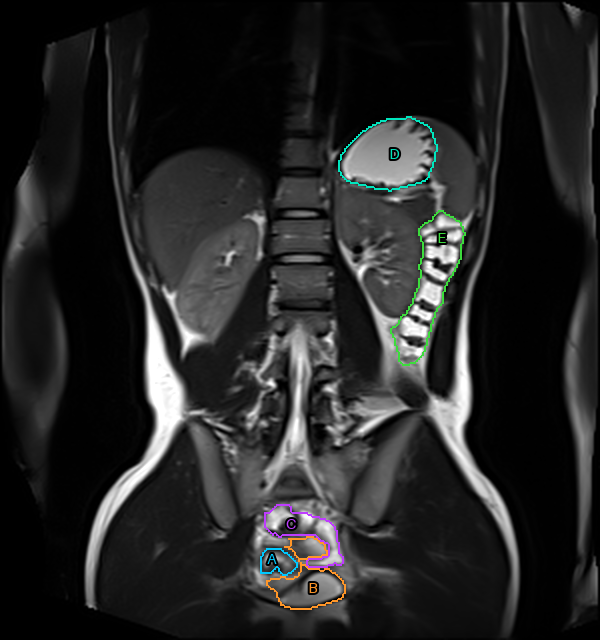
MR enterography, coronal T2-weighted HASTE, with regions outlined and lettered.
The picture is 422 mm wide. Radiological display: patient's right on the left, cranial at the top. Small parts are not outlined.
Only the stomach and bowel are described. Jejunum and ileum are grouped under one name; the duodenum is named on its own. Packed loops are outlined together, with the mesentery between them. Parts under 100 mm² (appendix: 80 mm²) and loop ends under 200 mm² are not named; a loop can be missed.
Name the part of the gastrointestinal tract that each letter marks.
A: jejunum/ileum
B: rectum
C: sigmoid colon
D: stomach
E: descending colon